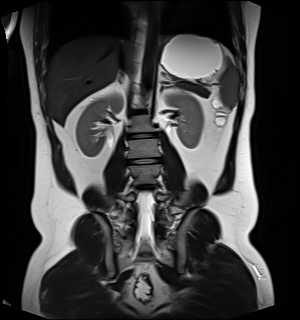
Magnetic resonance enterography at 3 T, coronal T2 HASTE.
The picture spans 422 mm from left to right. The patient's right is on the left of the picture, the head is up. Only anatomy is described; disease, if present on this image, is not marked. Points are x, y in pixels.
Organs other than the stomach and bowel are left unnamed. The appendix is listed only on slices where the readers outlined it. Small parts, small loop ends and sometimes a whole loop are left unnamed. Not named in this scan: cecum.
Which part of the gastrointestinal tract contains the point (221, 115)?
Descending colon.
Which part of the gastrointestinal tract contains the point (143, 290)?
Rectum.
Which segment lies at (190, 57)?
Stomach.
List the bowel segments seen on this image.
The slice passes through the stomach on the left side, the descending colon on the left side and the rectum.